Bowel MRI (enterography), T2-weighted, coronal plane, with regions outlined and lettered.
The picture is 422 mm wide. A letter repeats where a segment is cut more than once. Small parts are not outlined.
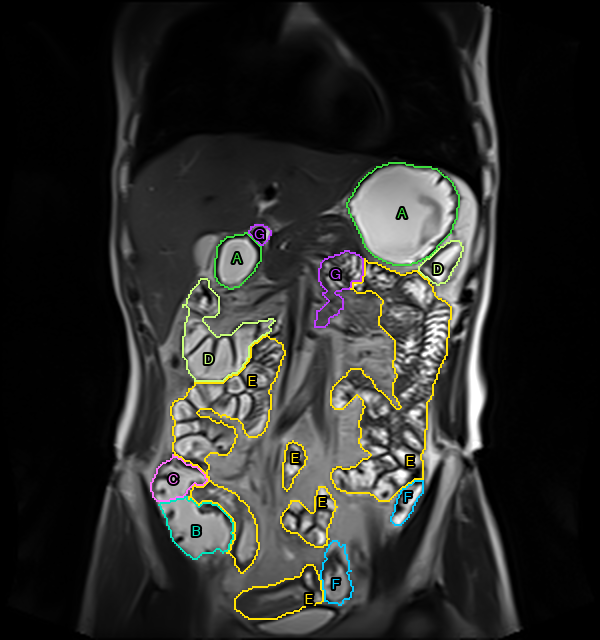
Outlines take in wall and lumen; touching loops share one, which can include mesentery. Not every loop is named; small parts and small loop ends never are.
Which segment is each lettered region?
A: stomach
B: cecum
C: ascending colon
D: transverse colon
E: small intestine
F: sigmoid colon
G: duodenum